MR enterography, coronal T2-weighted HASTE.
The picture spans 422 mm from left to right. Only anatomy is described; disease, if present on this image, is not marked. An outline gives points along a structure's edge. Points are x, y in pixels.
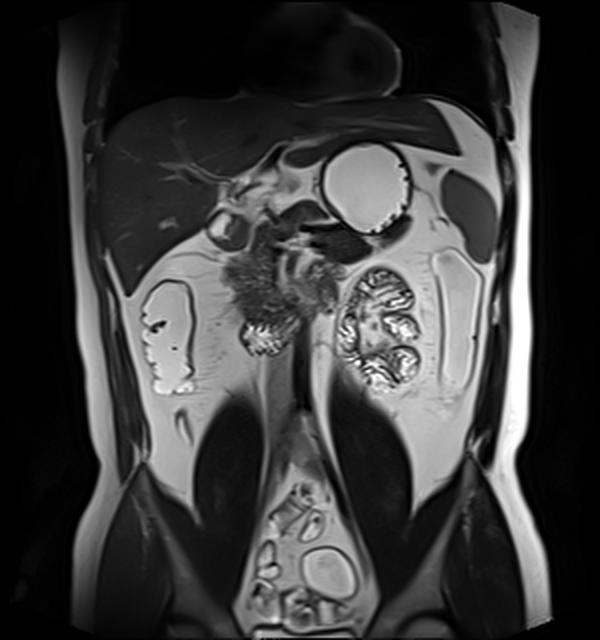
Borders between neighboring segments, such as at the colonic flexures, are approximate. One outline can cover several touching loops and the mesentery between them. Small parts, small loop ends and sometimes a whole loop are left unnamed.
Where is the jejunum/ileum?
Outline (268, 538) (275, 542) (277, 563) (281, 566) (281, 575) (273, 582) (275, 589) (305, 586) (312, 594) (328, 602) (345, 604) (351, 610) (345, 621) (313, 633) (290, 633) (279, 625) (266, 623) (255, 607) (244, 607) (248, 584) (254, 577) (256, 552); outline (300, 482) (311, 486) (313, 507) (323, 514) (321, 535) (307, 543) (298, 539) (305, 515) (294, 521) (279, 537) (268, 533) (266, 525) (268, 514) (284, 501) (292, 486); outline (374, 266) (389, 268) (407, 282) (415, 296) (413, 307) (407, 311) (421, 328) (419, 337) (413, 342) (421, 354) (421, 367) (409, 381) (400, 383) (389, 393) (372, 391) (362, 381) (360, 372) (348, 367) (336, 351) (336, 326) (344, 304) (358, 278), minus the area inside outline (368, 298) (383, 306) (379, 314) (381, 327) (397, 342) (389, 349) (369, 353) (360, 349) (358, 304).
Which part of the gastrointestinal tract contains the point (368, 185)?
Stomach.
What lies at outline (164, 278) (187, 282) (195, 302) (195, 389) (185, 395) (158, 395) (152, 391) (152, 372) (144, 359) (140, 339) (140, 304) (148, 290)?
Ascending colon.
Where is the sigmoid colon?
Outline (316, 546) (335, 546) (351, 558) (359, 580) (359, 589) (353, 599) (334, 603) (306, 587) (300, 575) (300, 558) (306, 550).
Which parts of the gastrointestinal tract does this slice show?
This slice shows the stomach on both sides, the duodenum, the jejunum/ileum on both sides, the appendix on the right side, the ascending colon on the right side, the descending colon on the left side and the sigmoid colon.